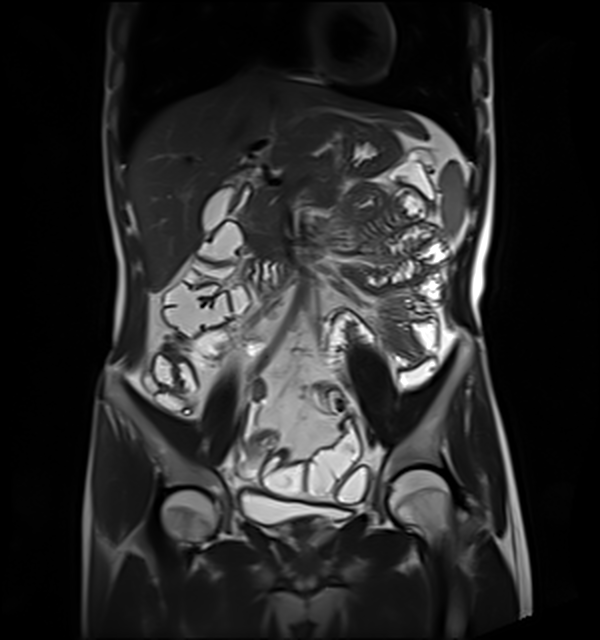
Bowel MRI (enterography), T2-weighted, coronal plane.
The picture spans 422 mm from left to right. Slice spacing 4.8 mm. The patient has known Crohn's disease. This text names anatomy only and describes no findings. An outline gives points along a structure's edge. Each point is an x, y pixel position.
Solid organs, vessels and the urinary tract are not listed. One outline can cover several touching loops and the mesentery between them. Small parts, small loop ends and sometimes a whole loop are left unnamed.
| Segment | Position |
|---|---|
| stomach | outline (352, 126) (369, 126) (389, 132) (391, 139) (401, 146) (401, 153) (393, 165) (375, 175) (348, 173) (344, 167) (344, 142) (346, 132) |
| duodenum | outline (244, 182) (253, 186) (253, 195) (239, 213) (232, 213) (230, 204); outline (250, 258) (279, 260) (291, 273) (279, 289) (258, 295) (248, 291) (240, 279) (240, 272) |
| small intestine (jejunum and ileum) | outline (230, 320) (237, 324) (237, 329) (231, 334) (229, 347) (217, 359) (193, 360) (199, 387) (187, 398) (193, 406) (190, 407) (180, 397) (182, 386) (178, 379) (176, 358) (178, 354) (189, 356) (190, 342) (202, 332) (219, 328); outline (256, 378) (265, 382) (267, 395) (255, 416) (251, 433) (275, 430) (279, 434) (275, 449) (289, 450) (290, 460) (307, 460) (318, 448) (333, 444) (340, 435) (338, 424) (344, 416) (341, 413) (322, 413) (314, 403) (312, 384) (325, 380) (337, 384) (349, 396) (349, 409) (355, 418) (363, 451) (357, 463) (325, 497) (280, 497) (270, 493) (257, 479) (244, 479) (238, 475) (236, 452) (244, 439) (250, 384); outline (358, 182) (373, 182) (388, 194) (393, 194) (400, 186) (413, 188) (429, 204) (429, 219) (441, 228) (441, 237) (449, 246) (449, 257) (443, 264) (443, 299) (437, 310) (439, 347) (433, 355) (397, 371) (390, 356) (379, 345) (352, 339) (341, 371) (334, 371) (326, 365) (320, 349) (322, 324) (326, 316) (338, 308) (353, 310) (374, 330) (380, 323) (378, 310) (384, 300) (364, 293) (342, 275) (344, 264) (374, 259) (372, 248) (360, 235) (358, 218) (342, 209) (346, 192) |
| appendix | outline (176, 402) (179, 402) (180, 404) (185, 404) (186, 406) (193, 408) (191, 415) (184, 415) (183, 413) (176, 411) (176, 408) (174, 407) (174, 404) |
| cecum | outline (160, 350) (169, 350) (175, 362) (179, 399) (173, 407) (160, 405) (140, 383) (142, 372) (148, 367) (152, 356) |
| transverse colon | outline (224, 220) (241, 226) (243, 245) (239, 248) (235, 271) (219, 285) (222, 290) (234, 286) (245, 288) (251, 294) (251, 305) (245, 313) (232, 317) (223, 325) (210, 327) (195, 339) (186, 339) (162, 321) (160, 298) (182, 279) (202, 240); outline (408, 152) (417, 154) (427, 172) (415, 187) (400, 185) (388, 179) (390, 170) |
| descending colon | outline (428, 358) (435, 358) (435, 365) (425, 381) (407, 387) (400, 385) (400, 372) (415, 368); outline (426, 176) (429, 176) (435, 190) (435, 207) (416, 189) |
| sigmoid colon | outline (360, 464) (367, 464) (371, 470) (367, 497) (357, 505) (340, 505) (332, 492) |